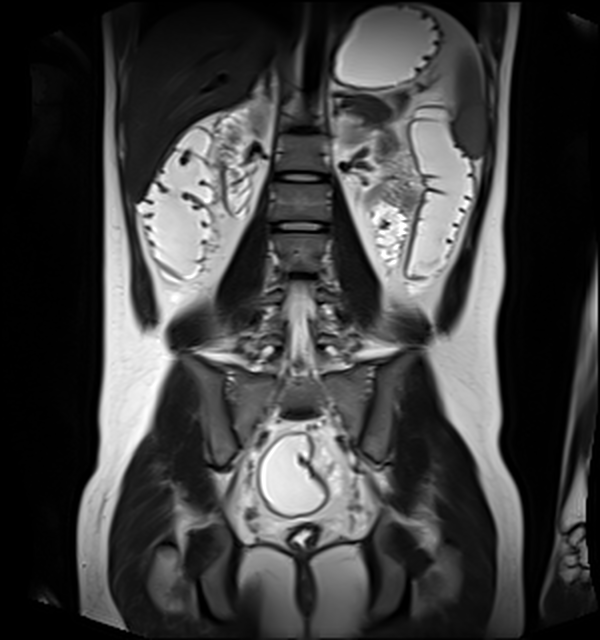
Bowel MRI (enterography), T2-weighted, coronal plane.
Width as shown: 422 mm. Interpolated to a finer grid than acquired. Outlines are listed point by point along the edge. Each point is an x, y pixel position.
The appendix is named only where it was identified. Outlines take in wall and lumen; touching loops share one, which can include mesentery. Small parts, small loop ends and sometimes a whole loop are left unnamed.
The stomach lies at outline 378,2 413,2 433,14 443,32 439,53 409,83 383,91 344,87 336,83 330,73 332,52 350,20.
The duodenum is seen at outline 242,106 249,108 251,114 247,127 241,132 241,139 251,160 253,195 247,213 236,219 226,213 220,197 222,168 216,165 214,138 210,132 220,116.
The jejunum/ileum lies at outline 386,174 411,182 415,198 409,233 399,261 391,271 386,269 376,251 374,226 366,219 366,208 380,195.
Ascending colon: outline 192,126 209,130 213,149 207,161 221,168 221,193 209,206 215,237 197,277 168,283 148,251 136,206 144,199 166,154.
The descending colon is seen at outline 434,98 441,98 449,108 453,116 451,131 455,143 473,160 475,195 459,226 445,269 431,285 410,293 402,266 424,186 410,153 406,128 414,110.
The sigmoid colon lies at outline 288,432 305,432 313,442 313,451 266,451 278,436.
The rectum appears in 2 parts: outline 308,450 313,452 311,465 323,478 329,499 313,515 295,519 278,517 266,509 258,495 258,460 266,452 279,454; outline 304,524 317,526 317,537 313,541 310,539 305,549 298,549 288,543 288,536 292,530.